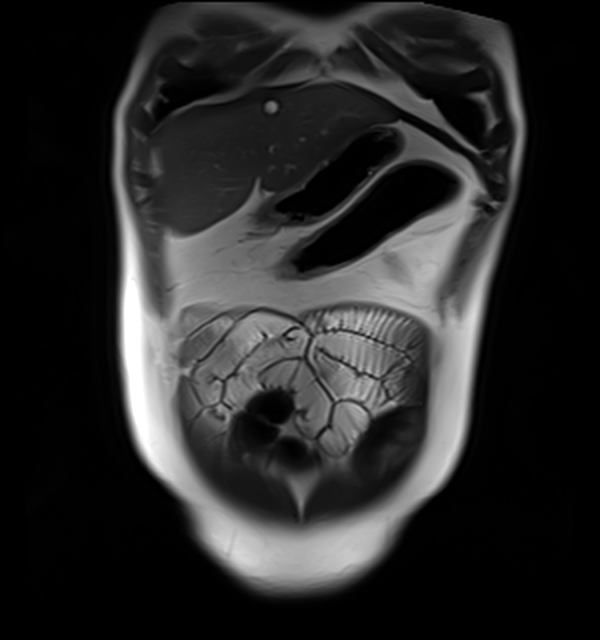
MR enterography, coronal T2-weighted HASTE.
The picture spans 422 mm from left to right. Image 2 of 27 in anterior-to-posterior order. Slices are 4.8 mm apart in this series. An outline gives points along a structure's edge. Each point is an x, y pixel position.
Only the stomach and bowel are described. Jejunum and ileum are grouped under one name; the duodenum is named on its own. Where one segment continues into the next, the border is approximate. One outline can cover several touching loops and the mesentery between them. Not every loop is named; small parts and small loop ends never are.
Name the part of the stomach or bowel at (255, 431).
Sigmoid colon.
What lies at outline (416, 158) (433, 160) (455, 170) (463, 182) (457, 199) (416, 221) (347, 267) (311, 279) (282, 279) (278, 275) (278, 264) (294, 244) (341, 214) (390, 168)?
Transverse colon.
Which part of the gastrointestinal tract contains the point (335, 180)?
Stomach.
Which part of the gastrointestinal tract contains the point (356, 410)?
Small intestine.
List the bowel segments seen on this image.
Seen on this image: the stomach on both sides of the midline, the small intestine on both sides of the midline, the transverse colon and the sigmoid colon on both sides of the midline.